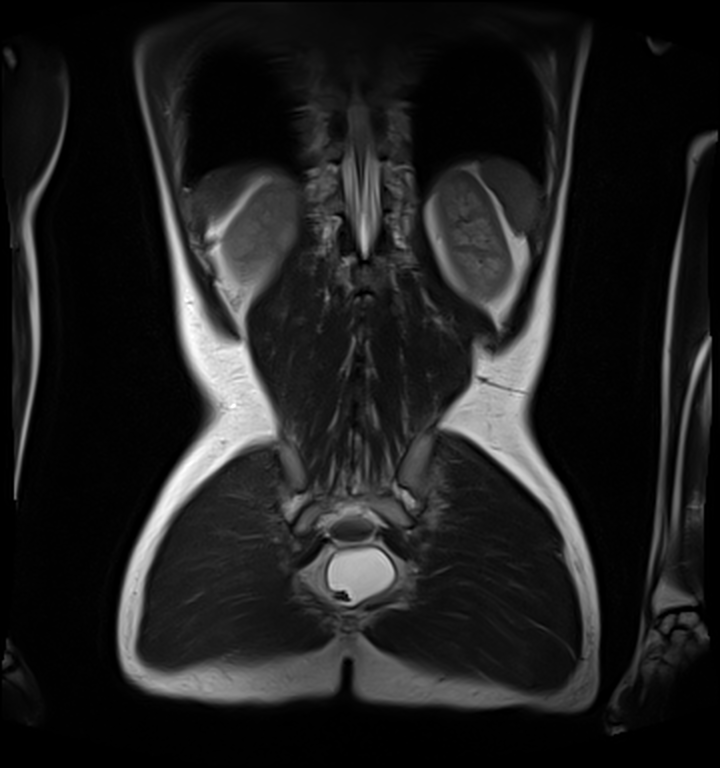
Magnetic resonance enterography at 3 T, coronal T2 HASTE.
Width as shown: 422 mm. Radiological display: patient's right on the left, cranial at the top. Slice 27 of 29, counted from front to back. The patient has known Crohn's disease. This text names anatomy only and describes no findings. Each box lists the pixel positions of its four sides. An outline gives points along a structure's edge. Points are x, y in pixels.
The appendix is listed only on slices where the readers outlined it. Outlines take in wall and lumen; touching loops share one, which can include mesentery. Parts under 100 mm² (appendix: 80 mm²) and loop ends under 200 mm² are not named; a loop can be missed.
Seen on this image: the rectum.
The rectum lies at box left=324, top=544, right=397, bottom=609.